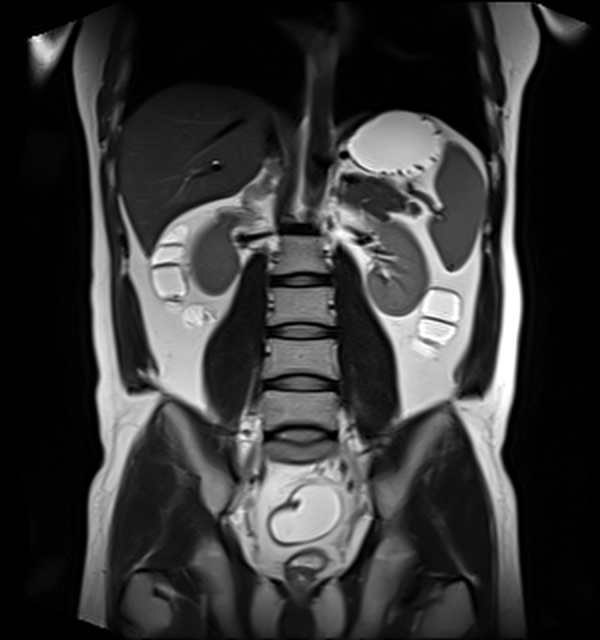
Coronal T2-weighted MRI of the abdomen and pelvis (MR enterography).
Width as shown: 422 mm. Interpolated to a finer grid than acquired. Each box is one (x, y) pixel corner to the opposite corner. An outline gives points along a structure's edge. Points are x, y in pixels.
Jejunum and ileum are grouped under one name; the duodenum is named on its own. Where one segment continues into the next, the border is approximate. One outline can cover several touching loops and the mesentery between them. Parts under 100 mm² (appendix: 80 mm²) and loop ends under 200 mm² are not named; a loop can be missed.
Seen on this image: the stomach to the left of the midline, the jejunum/ileum to the right of the midline, the ascending colon to the right of the midline, the descending colon to the left of the midline and the rectum.
The stomach is seen at box (340, 108) to (445, 177).
Jejunum/ileum: box (182, 302) to (215, 327).
The ascending colon is seen at box (148, 220) to (189, 305).
Descending colon: box (412, 286) to (463, 359).
Rectum, 2 separate parts: box (266, 482) to (343, 547); box (284, 548) to (329, 589).